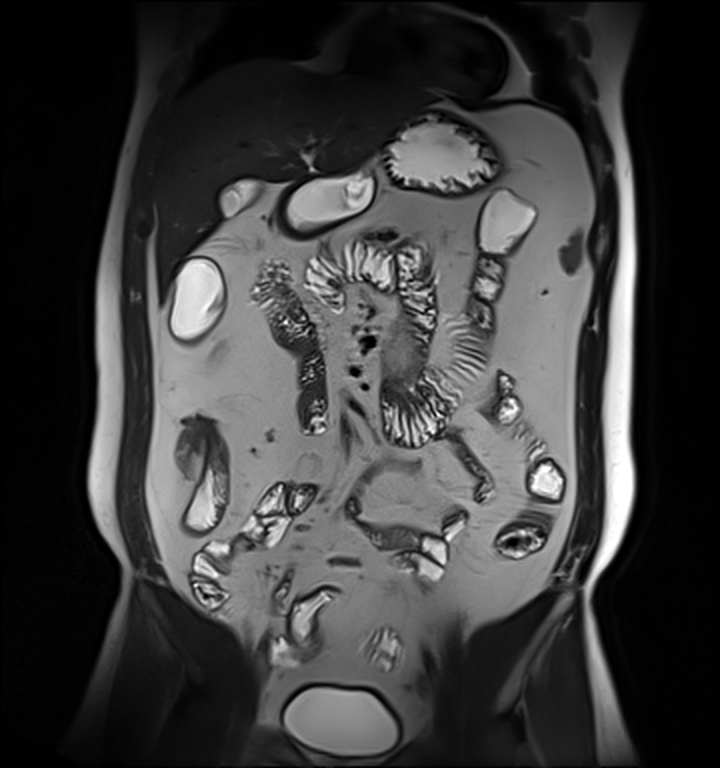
Coronal T2-weighted MRI of the abdomen and pelvis (MR enterography).
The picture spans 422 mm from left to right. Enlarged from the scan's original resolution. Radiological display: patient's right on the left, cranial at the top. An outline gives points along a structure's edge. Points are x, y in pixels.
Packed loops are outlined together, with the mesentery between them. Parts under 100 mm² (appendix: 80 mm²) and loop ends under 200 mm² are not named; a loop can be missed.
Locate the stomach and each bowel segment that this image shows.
The stomach lies in 2 separate regions: outline 352,170 377,172 375,201 365,213 309,239 290,239 278,229 274,210 284,188 310,174 343,174; outline 432,110 457,114 481,128 501,150 505,171 485,189 467,197 450,199 396,189 378,167 382,152 400,128.
The small intestine lies in 7 separate regions: outline 202,416 213,418 221,430 231,483 227,488 227,505 217,529 194,537 182,529 180,514 188,503 198,472 206,465 200,438 194,429 196,420; outline 274,482 315,482 319,495 291,522 285,537 273,549 238,551 233,556 229,573 220,575 217,581 231,594 227,605 233,604 235,611 227,621 218,619 192,595 188,583 192,556 208,540 231,540; outline 264,262 289,266 289,287 315,324 327,386 329,425 323,435 304,435 300,431 296,417 298,360 274,341 264,312 250,297; outline 286,632 291,634 291,647 301,665 280,667 276,663 270,667 266,659 266,640 271,638 275,642; outline 290,566 293,568 293,579 289,597 293,603 291,609 284,613 274,607 272,590 284,570; outline 358,238 384,248 393,248 404,240 423,244 433,256 439,278 435,288 437,309 457,316 465,308 467,317 486,332 495,330 487,369 477,379 461,384 463,399 449,420 493,478 495,497 485,505 472,499 474,478 454,457 449,441 436,439 419,449 402,449 388,443 382,433 378,405 380,350 388,337 388,326 400,311 398,298 380,293 367,283 346,283 343,289 347,305 336,313 304,287 302,274 310,256 322,246 339,250, excluding the area inside outline 438,314 451,330 453,348 451,363 443,369 426,363 428,348 438,325; outline 384,458 404,462 421,458 423,465 417,473 380,473 372,477 361,496 362,520 382,526 407,524 420,530 439,532 442,516 450,506 459,504 469,512 465,529 449,546 445,575 429,589 415,577 400,573 392,565 392,554 376,549 355,523 343,515 335,521 330,519 330,514 344,503 356,480 374,462.
The cecum occupies outline 186,414 195,420 193,441 199,450 199,469 191,479 184,477 174,459 178,422.
Ascending colon: outline 198,254 213,256 219,262 227,303 217,327 203,341 186,345 174,341 168,333 166,310 180,262.
The transverse colon is seen at outline 496,188 509,188 537,208 537,221 525,237 502,231 491,219 484,221 480,217 482,202.
Descending colon, 2 separate parts: outline 478,212 484,222 491,220 502,232 516,238 525,238 533,228 519,249 507,258 505,285 493,304 493,331 486,331 466,313 466,300 470,295 468,284 478,257 474,239; outline 496,368 515,376 515,393 523,406 523,417 531,420 539,435 547,440 547,447 557,454 565,474 565,497 557,508 549,539 523,561 500,557 494,545 496,532 513,524 528,501 524,493 524,460 528,454 509,433 484,423 478,411 480,404 494,393 492,374.
The sigmoid colon lies in 2 separate regions: outline 320,584 339,584 343,595 323,606 317,620 321,653 311,661 304,661 294,653 292,634 286,631 284,614 292,609 292,596 296,592 303,594; outline 380,628 391,628 403,646 403,655 391,671 378,669 368,659 364,647 368,636.